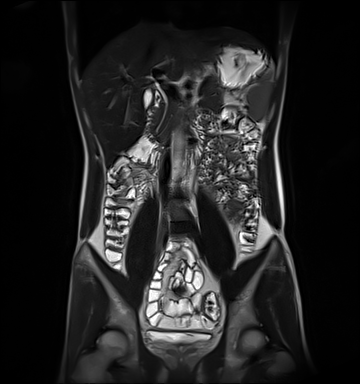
Coronal T2-weighted MRI of the abdomen and pelvis (MR enterography).
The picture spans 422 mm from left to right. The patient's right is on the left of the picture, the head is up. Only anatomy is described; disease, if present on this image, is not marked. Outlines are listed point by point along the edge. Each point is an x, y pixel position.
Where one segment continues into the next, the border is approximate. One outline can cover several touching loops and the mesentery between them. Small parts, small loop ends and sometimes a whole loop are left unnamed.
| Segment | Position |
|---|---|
| stomach | outline (224, 42) (254, 44) (262, 47) (268, 55) (269, 63) (267, 69) (240, 91) (227, 91) (220, 85) (214, 60) (218, 47) |
| duodenum | outline (150, 87) (156, 88) (160, 92) (164, 103) (162, 108) (156, 109) (153, 113) (153, 134) (165, 148) (158, 163) (157, 170) (153, 173) (142, 165) (133, 163) (126, 156) (127, 150) (144, 130) (146, 115) (142, 105) (141, 95) (144, 89); outline (197, 103) (199, 103) (199, 105) (205, 110) (208, 119) (205, 125) (201, 154) (198, 158) (195, 158) (195, 165) (192, 167) (184, 164) (184, 157) (185, 149) (194, 150) (197, 145) (200, 143) (200, 140) (194, 135) (190, 128) |
| small bowel | outline (139, 172) (143, 172) (151, 178) (151, 191) (141, 203) (138, 204) (135, 201) (126, 199) (125, 195) (132, 187) (133, 178); outline (169, 241) (181, 244) (187, 243) (196, 257) (197, 263) (203, 272) (204, 282) (197, 291) (190, 294) (188, 299) (197, 316) (203, 316) (213, 323) (214, 326) (211, 329) (159, 328) (152, 326) (145, 316) (149, 284) (157, 267) (159, 258), excluding the area inside outline (178, 249) (180, 249) (184, 253) (185, 257) (179, 260) (177, 268) (168, 278) (167, 286) (173, 292) (182, 287) (184, 288) (184, 290) (177, 299) (173, 299) (164, 295) (161, 289) (163, 272) (170, 263) (173, 253); outline (210, 112) (216, 116) (218, 123) (226, 133) (235, 132) (242, 139) (245, 143) (244, 148) (247, 151) (248, 160) (255, 163) (255, 179) (259, 198) (252, 199) (245, 211) (246, 218) (241, 225) (233, 224) (229, 220) (223, 207) (215, 201) (210, 187) (200, 183) (197, 179) (198, 161) (203, 152) (206, 129) (211, 117) |
| cecum | outline (105, 249) (121, 251) (122, 258) (121, 267) (119, 269) (115, 268) (107, 260) (104, 254) |
| ascending colon | outline (120, 156) (125, 156) (129, 160) (130, 167) (130, 173) (125, 179) (126, 186) (121, 192) (121, 195) (124, 197) (124, 204) (130, 209) (131, 213) (128, 219) (128, 232) (125, 244) (121, 250) (104, 249) (103, 207) (106, 195) (106, 170) |
| transverse colon | outline (226, 105) (238, 106) (241, 111) (236, 128) (223, 127) (221, 124) (219, 115) (222, 108) |
| descending colon | outline (241, 112) (246, 114) (254, 121) (259, 129) (260, 134) (257, 140) (255, 151) (250, 149) (246, 137) (237, 129) (239, 119) (242, 115); outline (255, 198) (260, 201) (256, 232) (257, 235) (253, 250) (250, 253) (244, 253) (241, 251) (238, 233) (242, 229) (242, 225) (247, 218) (246, 211) |
| sigmoid colon | outline (208, 291) (213, 291) (216, 294) (220, 305) (221, 314) (216, 322) (211, 321) (201, 312) (196, 313) (189, 299) (194, 292) (204, 294) |